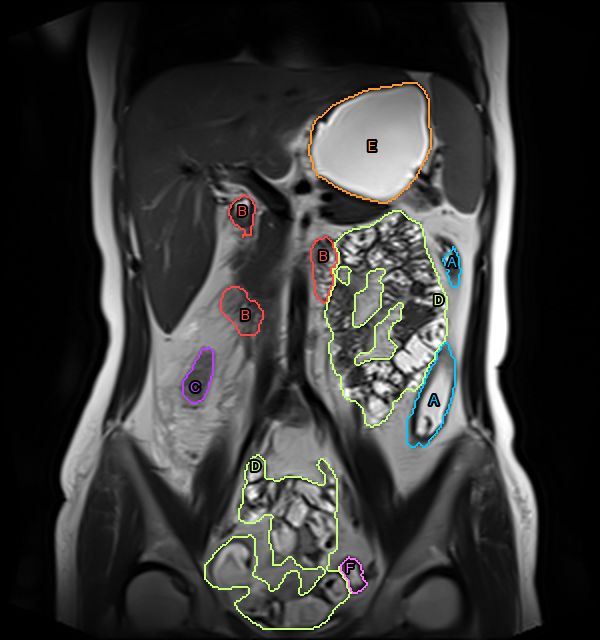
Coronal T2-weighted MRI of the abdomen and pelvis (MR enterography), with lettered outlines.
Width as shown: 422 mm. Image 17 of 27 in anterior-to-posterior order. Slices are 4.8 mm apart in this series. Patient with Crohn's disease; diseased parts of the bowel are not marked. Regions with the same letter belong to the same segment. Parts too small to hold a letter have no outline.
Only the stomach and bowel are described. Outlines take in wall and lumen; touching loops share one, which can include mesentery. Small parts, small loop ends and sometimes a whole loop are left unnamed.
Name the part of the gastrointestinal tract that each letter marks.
A: descending colon
B: duodenum
C: ascending colon
D: small intestine
E: stomach
F: sigmoid colon